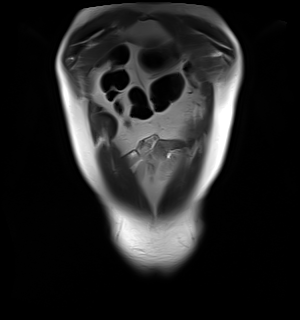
Coronal T2-weighted single-shot (HASTE) MR enterography: 7 slices, ordered from front to back.
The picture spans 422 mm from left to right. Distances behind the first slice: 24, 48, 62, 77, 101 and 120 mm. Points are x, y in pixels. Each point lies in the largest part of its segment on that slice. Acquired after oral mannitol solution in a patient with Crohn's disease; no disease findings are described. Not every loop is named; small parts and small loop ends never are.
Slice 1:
Stomach (161, 60), small bowel (133, 154), transverse colon (163, 91).
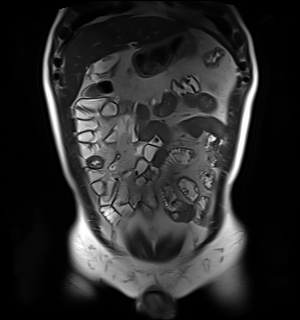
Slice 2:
Stomach (149, 61), small bowel (107, 212), ascending colon (94, 90), transverse colon (104, 67).
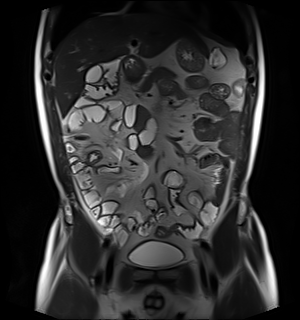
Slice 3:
Stomach (190, 58), small bowel (100, 221), cecum (75, 162), ascending colon (110, 87), transverse colon (217, 59), descending colon (238, 86), sigmoid colon (193, 232).
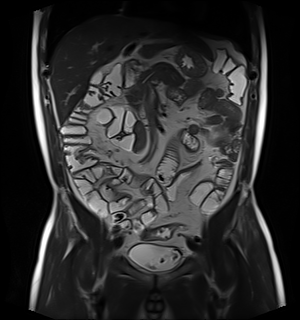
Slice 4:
Stomach (191, 63), duodenum (131, 69), small bowel (94, 208), cecum (73, 167), ascending colon (74, 133), transverse colon (219, 62), descending colon (236, 74), sigmoid colon (165, 232).
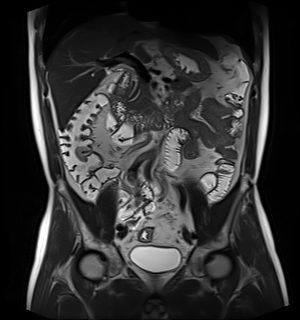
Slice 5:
Stomach (190, 65), duodenum (163, 119), small bowel (171, 145), cecum (80, 168), ascending colon (70, 141), descending colon (232, 62), sigmoid colon (145, 235).
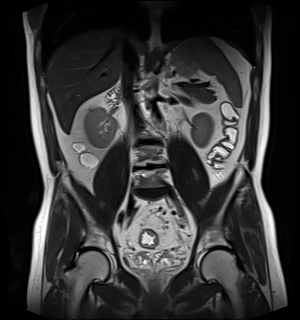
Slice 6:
Stomach (186, 66), duodenum (112, 98), cecum (90, 161), ascending colon (77, 147), descending colon (221, 151), sigmoid colon (148, 239), rectum (153, 287).
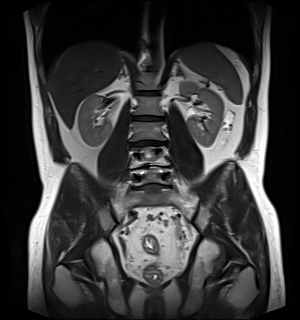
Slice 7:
Descending colon (229, 117), sigmoid colon (149, 242), rectum (153, 274).
Summary: stomach on slices 1, 2, 3, 4, 5 and 6; duodenum on slices 4, 5 and 6; small bowel on slices 1, 2, 3, 4 and 5; cecum on slices 3, 4, 5 and 6; ascending colon on slices 2, 3, 4, 5 and 6; transverse colon on slices 1, 2, 3 and 4; descending colon on slices 3, 4, 5, 6 and 7; sigmoid colon on slices 3, 4, 5, 6 and 7; rectum on slices 6 and 7.